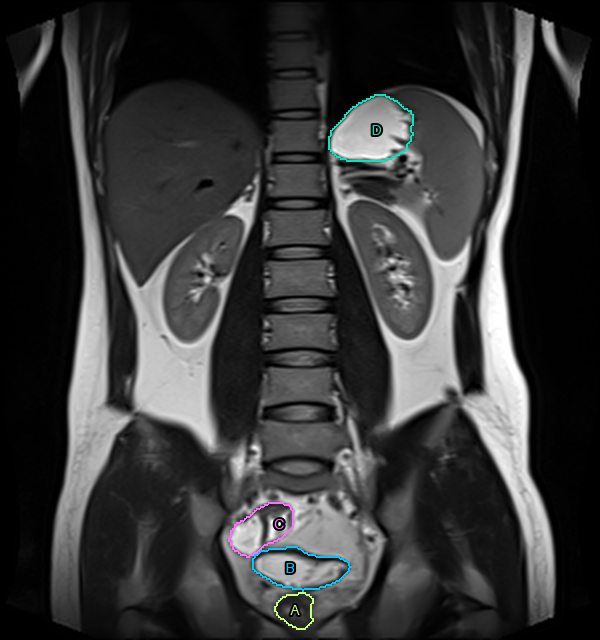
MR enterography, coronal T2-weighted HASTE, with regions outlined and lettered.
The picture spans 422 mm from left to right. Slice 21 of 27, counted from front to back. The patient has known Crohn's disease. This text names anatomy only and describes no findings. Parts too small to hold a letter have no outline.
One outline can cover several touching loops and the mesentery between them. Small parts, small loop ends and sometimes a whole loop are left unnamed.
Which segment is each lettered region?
A: rectum
B: sigmoid colon
C: small intestine
D: stomach